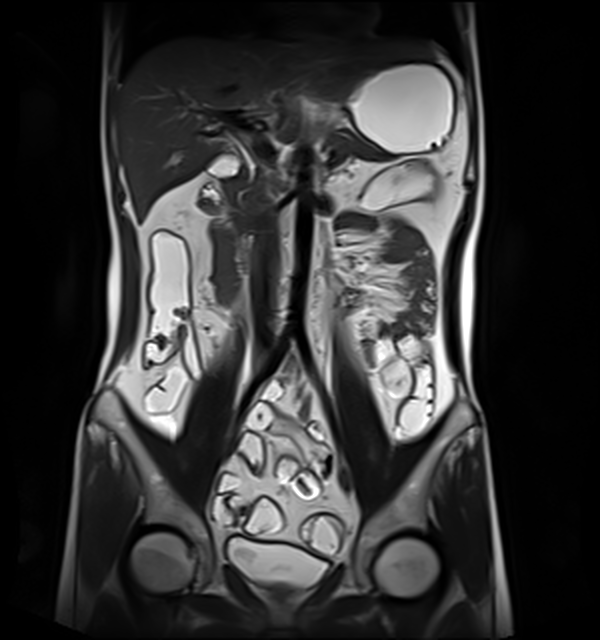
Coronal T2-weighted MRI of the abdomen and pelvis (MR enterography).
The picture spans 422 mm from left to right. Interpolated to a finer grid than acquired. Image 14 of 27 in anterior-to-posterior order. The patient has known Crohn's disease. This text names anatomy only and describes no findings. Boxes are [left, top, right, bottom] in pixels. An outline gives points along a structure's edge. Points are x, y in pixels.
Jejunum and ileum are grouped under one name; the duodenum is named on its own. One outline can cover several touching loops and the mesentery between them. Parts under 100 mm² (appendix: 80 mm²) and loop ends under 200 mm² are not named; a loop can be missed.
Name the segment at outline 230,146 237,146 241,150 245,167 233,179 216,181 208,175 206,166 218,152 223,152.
Duodenum.
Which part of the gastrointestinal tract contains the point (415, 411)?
Descending colon.
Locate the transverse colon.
Box [356, 158, 437, 211].
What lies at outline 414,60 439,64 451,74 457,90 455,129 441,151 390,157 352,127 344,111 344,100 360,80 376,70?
Stomach.
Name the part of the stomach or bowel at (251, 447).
Sigmoid colon.
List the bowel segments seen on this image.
Seen on this image: the stomach on the left side, the duodenum on the right side, the small bowel on both sides, the cecum on the right side, the ascending colon on the right side, the transverse colon on the left side, the descending colon on the left side and the sigmoid colon on both sides.